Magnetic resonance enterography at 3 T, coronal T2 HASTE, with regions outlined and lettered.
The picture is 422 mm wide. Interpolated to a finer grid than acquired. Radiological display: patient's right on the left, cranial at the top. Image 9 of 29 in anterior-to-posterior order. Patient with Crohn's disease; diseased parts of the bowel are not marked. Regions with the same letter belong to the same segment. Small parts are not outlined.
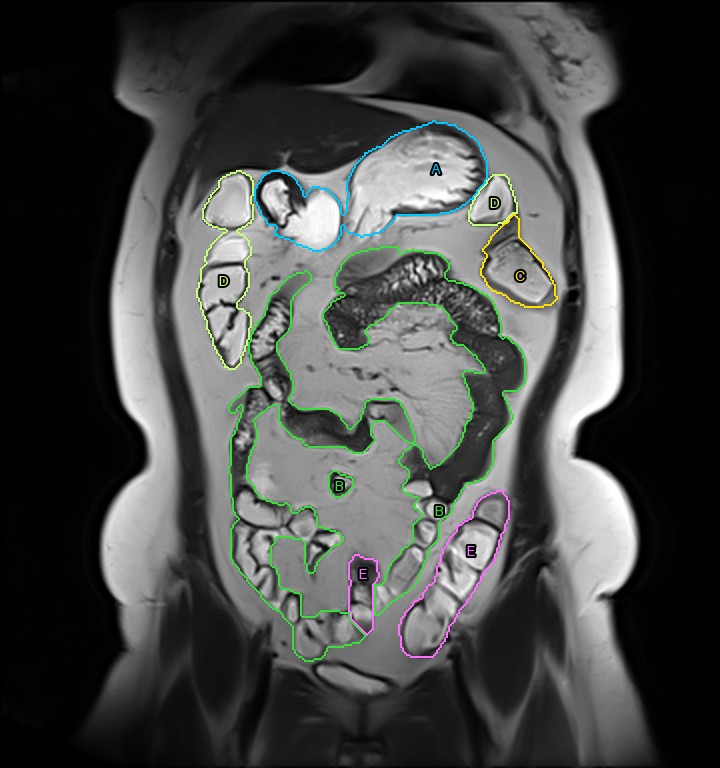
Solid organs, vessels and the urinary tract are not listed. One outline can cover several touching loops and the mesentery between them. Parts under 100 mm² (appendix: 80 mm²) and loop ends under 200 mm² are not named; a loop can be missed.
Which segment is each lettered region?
A: stomach
B: small intestine (jejunum and ileum)
C: descending colon
D: transverse colon
E: sigmoid colon